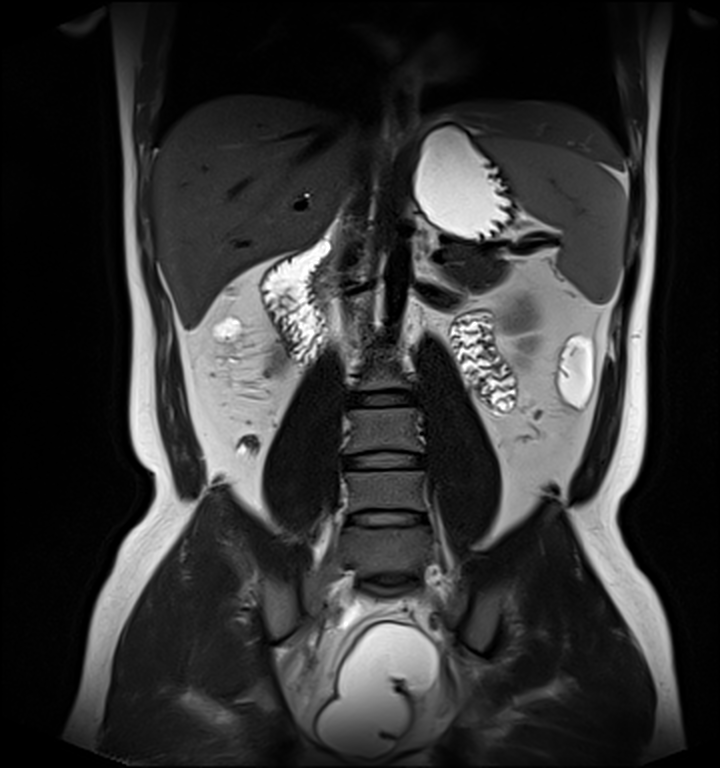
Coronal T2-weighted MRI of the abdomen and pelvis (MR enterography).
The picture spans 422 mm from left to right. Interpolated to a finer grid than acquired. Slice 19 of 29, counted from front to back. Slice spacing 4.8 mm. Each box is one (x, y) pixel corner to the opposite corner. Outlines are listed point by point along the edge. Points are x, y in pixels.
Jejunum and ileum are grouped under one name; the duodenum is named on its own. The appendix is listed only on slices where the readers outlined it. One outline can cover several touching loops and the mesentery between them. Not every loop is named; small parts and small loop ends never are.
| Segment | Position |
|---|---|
| stomach | box (408, 122) to (515, 243) |
| duodenum | outline 324,234 333,234 335,243 331,255 315,274 315,291 327,314 329,335 319,355 309,365 300,365 286,353 262,305 258,280 276,260 307,248 |
| small intestine | box (448, 308) to (519, 415) |
| appendix | box (236, 434) to (259, 455) |
| ascending colon | box (212, 316) to (241, 345) |
| descending colon | box (556, 334) to (595, 411) |
| sigmoid colon | outline 376,620 417,624 441,644 443,671 431,691 406,693 374,669 372,660 354,638 |
| rectum | box (312, 642) to (413, 761) |